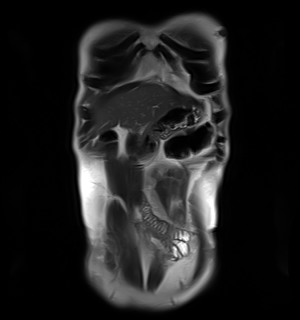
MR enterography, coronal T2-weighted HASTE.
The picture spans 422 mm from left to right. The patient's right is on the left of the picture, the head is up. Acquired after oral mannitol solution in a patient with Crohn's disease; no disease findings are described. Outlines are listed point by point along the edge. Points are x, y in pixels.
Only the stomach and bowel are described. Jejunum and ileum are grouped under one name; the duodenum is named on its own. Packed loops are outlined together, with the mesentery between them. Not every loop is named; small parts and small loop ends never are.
This slice shows the stomach on both sides of the midline, the small bowel on both sides of the midline and the transverse colon on both sides of the midline.
The stomach lies at outline 193,104 202,111 200,119 191,125 173,132 166,139 159,139 159,146 156,153 149,157 148,159 137,159 131,154 127,154 125,152 124,141 127,134 136,133 141,135 148,124 166,109 178,105.
The small bowel appears in 3 parts: outline 105,250 109,251 113,257 114,260 113,263 114,264 113,267 114,271 113,272 111,272 107,268 107,264 105,261 106,257 106,251; outline 141,191 144,192 150,209 155,216 168,224 177,226 182,229 187,229 191,232 191,237 189,240 190,252 187,255 176,261 161,259 140,239 138,229 135,227 135,224 143,221 139,207 139,194, minus the area inside outline 152,236 158,239 158,241 167,252 167,254 164,254 160,249 159,249 151,241 150,241 149,238; outline 162,161 167,161 177,165 184,171 184,176 181,178 175,178 170,175 164,175 157,181 153,187 147,189 146,172 156,167.
The transverse colon appears in 2 parts: outline 104,129 112,129 118,135 118,145 115,154 107,155 99,151 103,147 100,142 97,143 97,140; outline 205,122 209,122 213,128 213,133 208,146 196,154 192,154 181,159 165,156 163,146 169,138 179,133 183,133 189,128 197,127.